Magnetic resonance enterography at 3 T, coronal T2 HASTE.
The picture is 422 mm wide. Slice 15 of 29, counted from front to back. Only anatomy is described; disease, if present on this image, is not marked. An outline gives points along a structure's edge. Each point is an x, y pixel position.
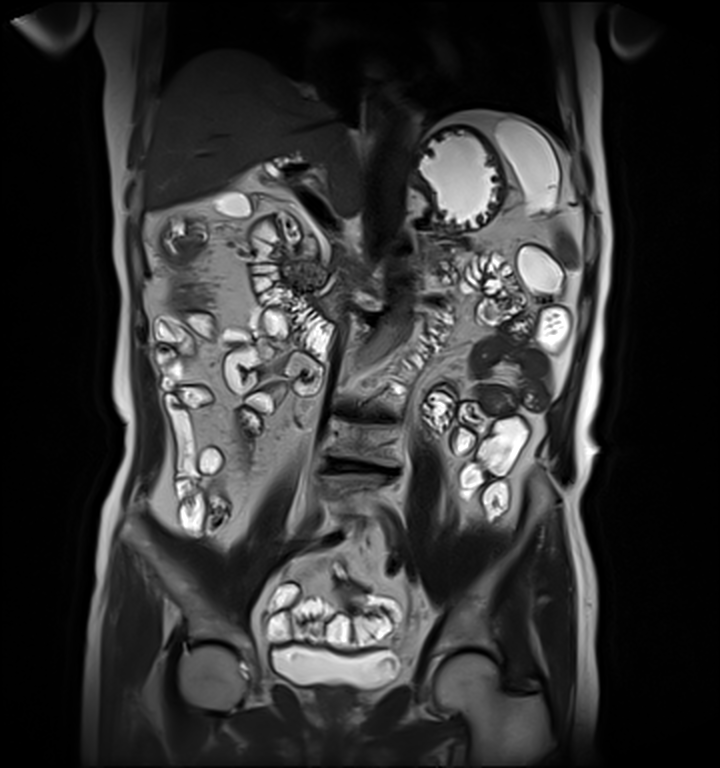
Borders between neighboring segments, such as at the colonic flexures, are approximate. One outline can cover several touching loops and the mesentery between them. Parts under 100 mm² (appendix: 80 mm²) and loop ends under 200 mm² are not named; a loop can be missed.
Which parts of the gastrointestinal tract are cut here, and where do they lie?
The stomach lies at outline 446,124 463,124 483,132 495,146 505,172 505,199 479,231 444,231 434,221 430,202 410,185 418,148 434,130.
The duodenum lies at outline 282,210 297,218 303,241 293,249 283,237 273,242 271,249 281,277 287,278 300,294 311,296 311,301 335,322 333,343 323,361 294,343 288,316 281,309 260,305 248,285 246,264 258,259 256,248 248,245 248,228 254,218.
Small bowel, 5 separate parts: outline 156,316 177,316 198,338 203,338 197,355 183,360 181,374 184,382 203,382 213,390 213,401 207,407 187,406 193,420 193,455 206,444 215,444 225,456 225,465 215,473 200,473 197,481 206,494 219,492 229,502 231,516 225,527 207,539 192,539 180,527 174,479 176,440 164,413 164,390 154,365 152,322; outline 254,306 281,310 289,324 289,337 281,342 285,346 281,353 274,353 257,364 265,370 265,375 255,380 256,390 268,382 290,383 292,378 284,375 282,362 292,350 307,350 325,366 325,371 315,397 302,399 290,389 271,415 261,416 261,431 255,437 248,437 246,428 236,419 234,409 236,404 244,403 244,398 228,389 220,362 232,349 222,345 222,330 245,330 246,318; outline 286,580 301,586 298,598 319,594 336,610 356,616 368,596 391,596 401,608 403,623 385,641 365,647 268,639 262,618 272,592; outline 446,304 453,310 453,323 439,353 432,355 427,367 403,386 405,391 401,395 394,393 392,380 400,375 400,362 420,341 416,334 427,330 434,316; outline 488,250 501,252 515,270 515,279 525,294 523,315 533,318 533,333 525,347 541,350 549,358 551,373 544,375 543,381 551,390 551,397 541,411 532,411 524,403 511,415 492,415 489,425 475,438 471,453 458,457 450,445 452,432 458,427 456,420 449,422 443,437 434,439 420,421 418,404 424,390 442,378 453,378 459,384 460,400 476,399 470,388 480,382 468,379 466,358 472,346 496,328 476,321 476,304 484,296 479,287 458,291 458,276 474,254, minus the area inside outline 500,362 517,364 519,379 525,382 525,387 518,387 515,395 514,390 503,383 482,381 494,373 492,366.
The ascending colon lies in 2 separate regions: outline 164,226 173,228 184,240 205,242 201,257 187,268 187,273 172,267 160,255 158,232; outline 176,276 199,280 211,296 211,313 217,320 215,343 198,337 170,309 166,290.
The transverse colon lies at outline 186,210 207,220 207,241 184,239 173,227 166,225 174,214.
The descending colon appears in 4 parts: outline 512,414 521,414 529,422 531,435 511,473 505,476 513,496 509,511 490,525 478,505 477,493 471,501 458,495 458,466 472,459 476,442 496,418; outline 506,116 527,120 545,134 552,146 557,146 561,164 559,211 551,219 532,221 524,213 526,204 518,182 494,141 494,126; outline 522,242 545,246 561,262 565,270 561,301 556,301 553,293 532,297 520,283 514,267 514,254; outline 542,304 563,304 573,314 567,341 555,357 532,341 534,318.
Sigmoid colon: outline 336,558 347,560 352,580 361,580 371,586 367,597 368,594 364,593 351,598 354,604 359,604 357,613 346,613 338,594 330,593 334,587 330,572.